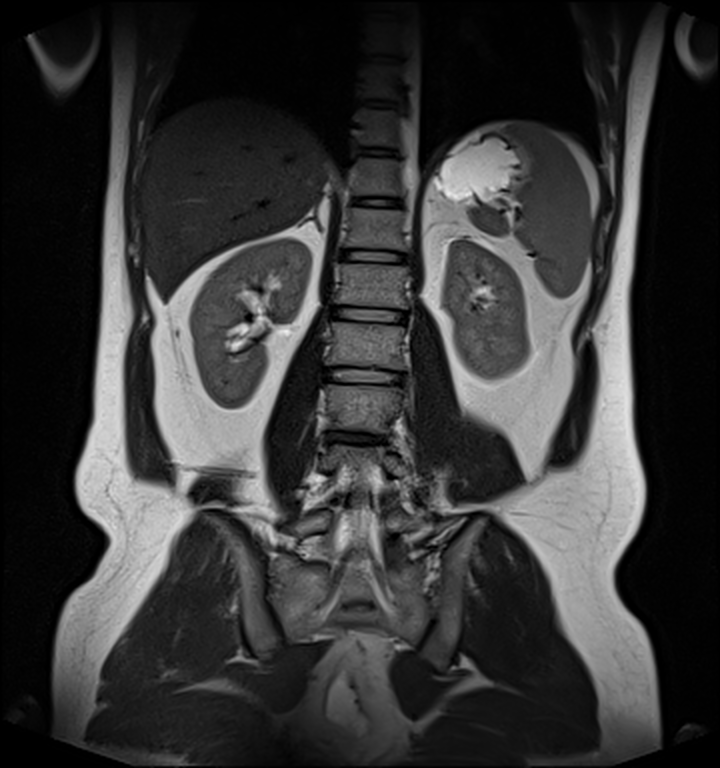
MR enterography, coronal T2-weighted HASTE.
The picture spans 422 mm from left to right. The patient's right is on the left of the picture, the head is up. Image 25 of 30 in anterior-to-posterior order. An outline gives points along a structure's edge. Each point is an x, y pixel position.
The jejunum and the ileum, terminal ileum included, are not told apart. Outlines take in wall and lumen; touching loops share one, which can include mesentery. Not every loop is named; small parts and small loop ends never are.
The stomach lies at outline (476, 128) (501, 134) (517, 148) (523, 160) (523, 177) (491, 203) (456, 203) (434, 189) (432, 176) (448, 146).
The rectum lies at outline (338, 672) (349, 672) (357, 688) (361, 709) (367, 718) (367, 731) (361, 735) (338, 727) (324, 713) (326, 688).